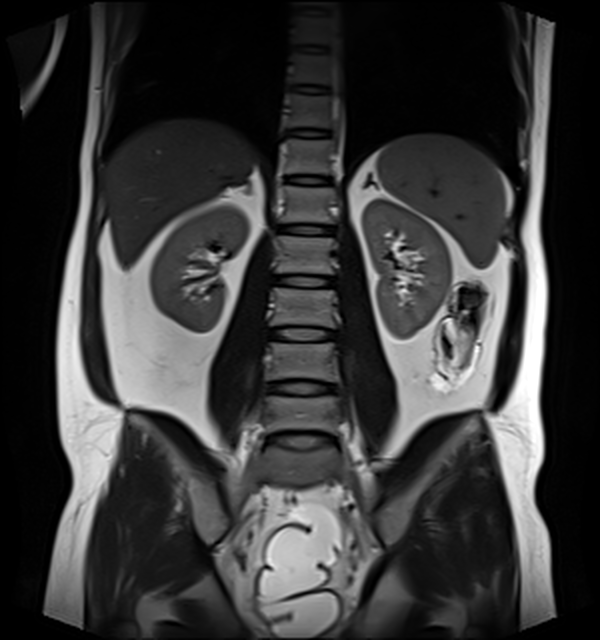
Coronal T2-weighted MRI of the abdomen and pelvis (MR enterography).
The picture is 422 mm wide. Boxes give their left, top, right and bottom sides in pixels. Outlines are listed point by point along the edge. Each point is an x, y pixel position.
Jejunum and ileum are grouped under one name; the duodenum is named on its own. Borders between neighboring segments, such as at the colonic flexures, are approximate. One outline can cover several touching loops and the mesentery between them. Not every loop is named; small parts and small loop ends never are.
The descending colon is seen at box left=428, top=280, right=493, bottom=395.
The sigmoid colon lies at outline (298, 506) (319, 506) (329, 510) (341, 528) (341, 549) (301, 525) (282, 525) (288, 521) (290, 510).
Rectum: box left=252, top=524, right=343, bottom=639.